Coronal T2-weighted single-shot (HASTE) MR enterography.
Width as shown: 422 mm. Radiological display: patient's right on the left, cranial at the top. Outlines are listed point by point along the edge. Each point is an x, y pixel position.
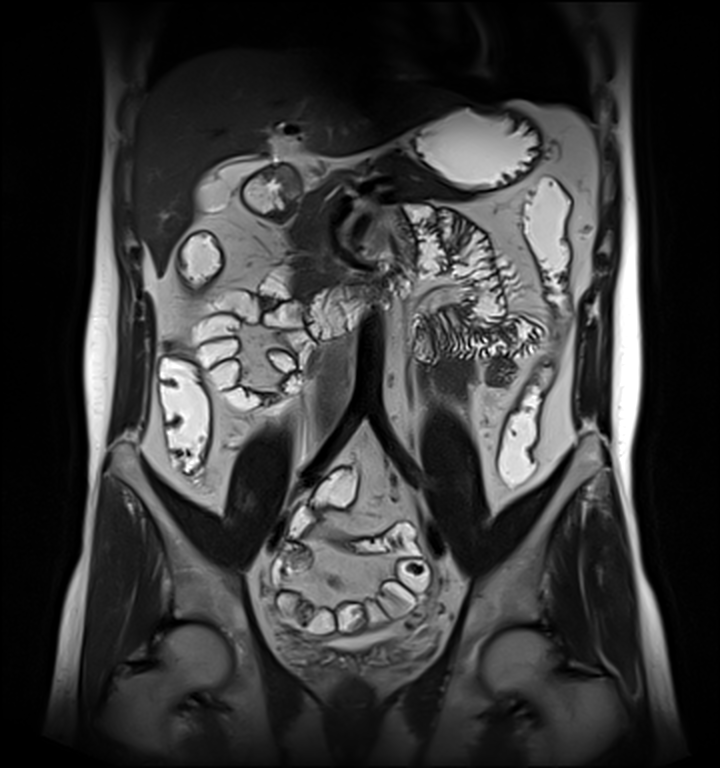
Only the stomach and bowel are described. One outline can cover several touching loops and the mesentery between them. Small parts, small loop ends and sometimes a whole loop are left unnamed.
The slice passes through the stomach on both sides of the midline, the duodenum on both sides of the midline, the small intestine on both sides of the midline, the ascending colon on the patient's right, the transverse colon on the patient's right, the descending colon on the patient's left, the sigmoid colon and the rectum.
{"stomach": "outline (274, 162) (287, 162) (297, 166) (303, 184) (301, 195) (294, 193) (281, 177) (270, 175) (268, 168); outline (462, 104) (484, 110) (513, 108) (527, 114) (543, 132) (543, 155) (533, 171) (509, 187) (472, 193) (450, 185) (424, 165) (412, 147) (416, 130) (426, 120)", "duodenum": "outline (268, 164) (269, 175) (281, 178) (299, 196) (293, 213) (279, 223) (244, 209) (238, 193) (240, 182) (248, 174); outline (404, 202) (429, 202) (435, 206) (435, 223) (445, 259) (433, 277) (422, 281) (418, 273) (411, 293) (403, 301) (389, 309) (372, 305) (357, 327) (339, 339) (318, 341) (310, 337) (304, 327) (304, 306) (316, 292) (340, 284) (365, 284) (390, 269) (396, 255) (394, 224)", "small intestine": "outline (276, 264) (289, 268) (289, 291) (301, 302) (301, 321) (309, 337) (317, 342) (317, 351) (305, 370) (301, 393) (281, 411) (238, 411) (206, 381) (192, 351) (192, 328) (208, 313) (212, 300) (232, 288) (255, 290), minus the area inside outline (244, 326) (263, 326) (275, 332) (277, 343) (265, 350) (265, 361) (279, 374) (277, 389) (256, 389) (244, 383) (240, 361) (240, 332); outline (300, 504) (305, 504) (317, 518) (303, 538) (313, 552) (313, 563) (292, 575) (285, 582) (286, 588) (301, 592) (318, 606) (330, 608) (342, 600) (373, 596) (380, 582) (392, 577) (396, 554) (356, 555) (334, 542) (344, 536) (371, 536) (396, 520) (409, 520) (417, 528) (417, 543) (433, 570) (427, 597) (403, 619) (357, 635) (312, 637) (284, 627) (274, 613) (274, 590) (268, 581) (268, 570) (286, 537) (290, 516); outline (436, 206) (455, 208) (489, 232) (495, 251) (517, 266) (519, 291) (509, 300) (509, 309) (537, 316) (549, 326) (549, 341) (543, 351) (524, 361) (515, 381) (505, 389) (486, 385) (480, 367) (479, 379) (469, 386) (465, 397) (444, 393) (422, 375) (412, 355) (414, 316) (433, 312) (460, 297) (460, 288) (453, 279) (445, 275) (434, 277) (446, 259) (436, 223)", "ascending colon": "outline (164, 340) (181, 340) (191, 348) (213, 404) (213, 439) (203, 464) (205, 471) (194, 471) (187, 479) (172, 465) (172, 456) (164, 443) (156, 393) (156, 366); outline (176, 260) (211, 264) (221, 268) (221, 273) (199, 299) (192, 299) (178, 281)", "transverse colon": "outline (200, 228) (211, 230) (219, 238) (225, 254) (223, 269) (211, 263) (176, 259) (184, 238)", "descending colon": "outline (544, 174) (557, 178) (573, 196) (573, 211) (567, 224) (573, 248) (569, 272) (573, 319) (557, 358) (555, 381) (541, 408) (539, 441) (533, 450) (537, 471) (525, 483) (508, 487) (494, 465) (500, 428) (518, 390) (552, 343) (550, 310) (542, 297) (538, 270) (520, 225) (524, 192)", "sigmoid colon": "outline (348, 462) (355, 462) (359, 468) (359, 491) (355, 503) (349, 511) (326, 511) (323, 515) (316, 515) (308, 507) (312, 490) (332, 468)", "rectum": "outline (352, 678) (367, 682) (375, 690) (375, 703) (365, 713) (348, 717) (334, 707) (332, 692)"}